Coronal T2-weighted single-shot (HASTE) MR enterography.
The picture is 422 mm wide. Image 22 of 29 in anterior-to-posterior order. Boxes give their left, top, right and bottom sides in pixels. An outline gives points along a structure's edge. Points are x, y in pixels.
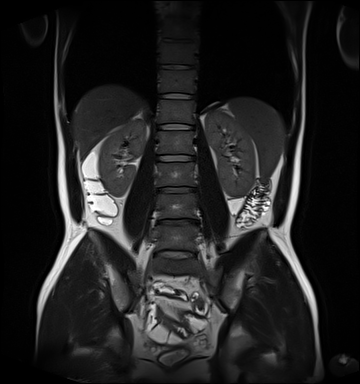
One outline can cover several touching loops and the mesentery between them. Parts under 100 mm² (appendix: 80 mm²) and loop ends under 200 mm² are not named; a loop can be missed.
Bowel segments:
- Small intestine (jejunum and ileum): outline (150, 302) (155, 303) (164, 314) (185, 324) (187, 329) (193, 334) (175, 344) (160, 343) (151, 338) (146, 331) (146, 309); outline (156, 280) (162, 280) (166, 285) (175, 290) (185, 291) (189, 296) (188, 300) (183, 300) (177, 297) (154, 295) (150, 288) (152, 283); outline (257, 182) (269, 184) (269, 208) (249, 226) (239, 228) (236, 225) (238, 217) (245, 206) (245, 201) (248, 197) (247, 195) (256, 185)
- Ascending colon: outline (92, 150) (94, 150) (97, 155) (97, 166) (103, 185) (118, 207) (118, 213) (109, 225) (102, 224) (96, 219) (96, 216) (90, 211) (84, 199) (80, 165)
- Descending colon: outline (244, 195) (246, 195) (247, 197) (244, 201) (242, 209) (237, 216) (236, 226) (233, 218) (229, 213) (227, 200) (229, 198)
- Sigmoid colon: outline (195, 291) (199, 294) (199, 297) (208, 308) (207, 319) (210, 322) (210, 325) (203, 332) (194, 334) (188, 329) (188, 326) (180, 320) (179, 312) (193, 309) (192, 302) (189, 299)
- Rectum: box left=156, top=345, right=190, bottom=368